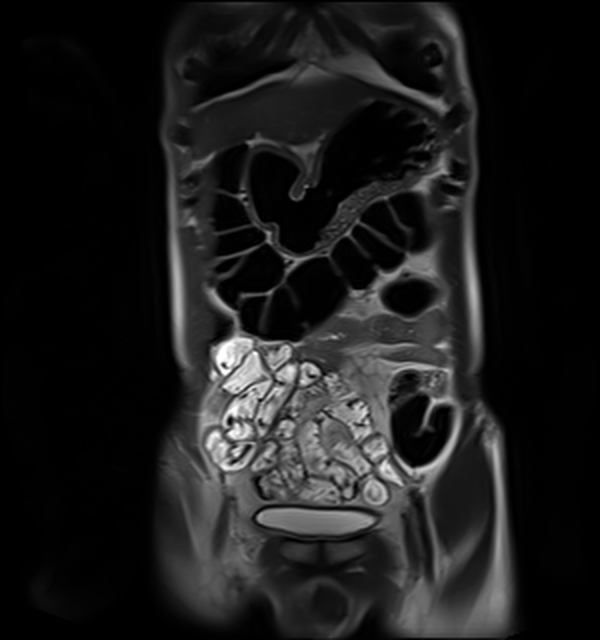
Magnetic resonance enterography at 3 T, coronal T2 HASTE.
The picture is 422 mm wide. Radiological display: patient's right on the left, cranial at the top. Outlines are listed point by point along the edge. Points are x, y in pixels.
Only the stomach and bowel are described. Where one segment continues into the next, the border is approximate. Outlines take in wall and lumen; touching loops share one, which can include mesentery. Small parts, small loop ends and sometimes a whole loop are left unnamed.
The stomach lies at outline 372,102 381,102 425,120 431,126 431,137 435,140 435,163 415,183 382,193 364,203 355,212 353,221 313,255 278,255 272,247 272,230 256,223 250,215 246,193 246,150 250,146 287,150 303,164 305,179 309,180 314,158 324,140 354,110.
The small intestine is seen at outline 432,310 449,314 449,335 437,346 445,354 445,367 451,368 447,389 441,395 434,395 422,387 418,374 413,369 406,369 405,363 390,363 380,357 382,350 397,346 397,343 362,343 343,350 349,354 349,365 341,373 369,404 373,425 391,444 391,453 405,476 403,485 389,486 391,495 385,505 370,507 359,501 350,501 337,507 300,507 293,499 266,501 256,493 252,474 247,469 222,473 208,459 202,438 206,428 218,421 222,411 222,406 214,401 216,386 208,381 208,368 212,365 210,346 220,335 222,316 233,320 236,332 251,334 258,340 293,342 301,338 302,342 307,342 340,339 333,333 321,337 312,335 312,330 332,314 340,318 401,316 417,320, not counting the area inside outline 312,396 323,396 327,405 315,417 298,425 294,418 310,405 308,400.
The transverse colon is seen at outline 232,146 247,148 243,162 245,187 241,188 243,191 239,195 245,200 253,223 265,230 265,237 278,256 297,262 331,248 352,227 364,204 402,188 415,188 425,194 433,241 421,253 408,253 395,271 380,271 371,285 350,289 343,305 303,337 293,341 258,339 240,329 236,312 218,297 212,285 214,258 210,249 212,228 208,223 208,206 214,188 206,168 218,152.
Sigmoid colon, 2 separate parts: outline 400,278 425,278 433,282 441,288 439,301 417,317 402,317 388,311 378,299 378,288; outline 400,370 417,374 419,389 429,394 432,406 438,400 455,406 455,427 447,445 431,465 419,471 402,465 388,435 390,384.